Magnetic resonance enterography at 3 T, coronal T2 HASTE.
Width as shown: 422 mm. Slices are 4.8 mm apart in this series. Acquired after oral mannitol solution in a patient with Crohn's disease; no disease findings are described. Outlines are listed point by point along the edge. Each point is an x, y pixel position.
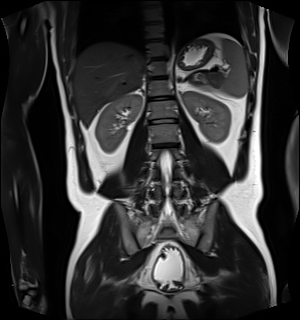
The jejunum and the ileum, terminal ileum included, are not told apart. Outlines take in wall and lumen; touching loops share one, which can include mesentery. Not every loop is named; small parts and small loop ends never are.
This slice shows the stomach, the sigmoid colon and the rectum.
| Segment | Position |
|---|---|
| stomach | outline 201,38 208,39 214,44 212,57 201,67 190,70 181,69 177,64 179,52 186,45 |
| sigmoid colon | outline 167,244 174,245 180,250 180,252 167,254 160,253 161,248 |
| rectum | outline 181,252 185,262 185,278 182,282 184,285 183,288 176,292 164,292 158,289 151,280 151,270 156,258 160,254 178,254 |